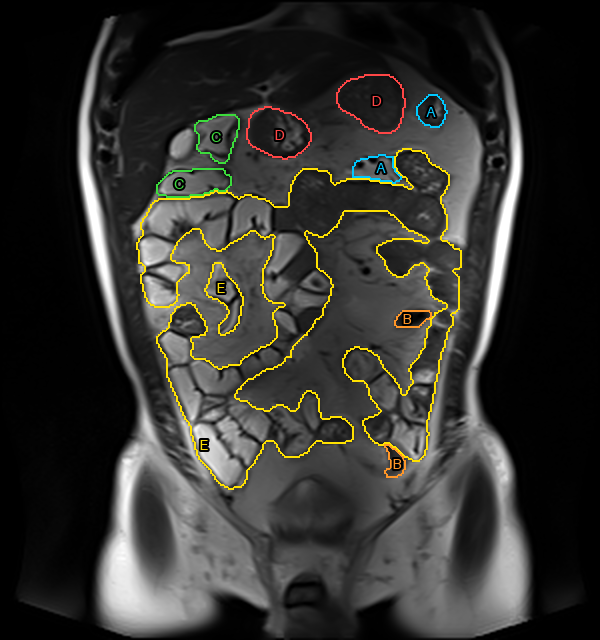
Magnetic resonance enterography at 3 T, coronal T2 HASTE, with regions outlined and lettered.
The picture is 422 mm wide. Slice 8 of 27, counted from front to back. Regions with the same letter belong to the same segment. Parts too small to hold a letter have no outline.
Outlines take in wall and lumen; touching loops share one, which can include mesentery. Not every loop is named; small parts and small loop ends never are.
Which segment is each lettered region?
A: transverse colon
B: sigmoid colon
C: ascending colon
D: stomach
E: jejunum/ileum